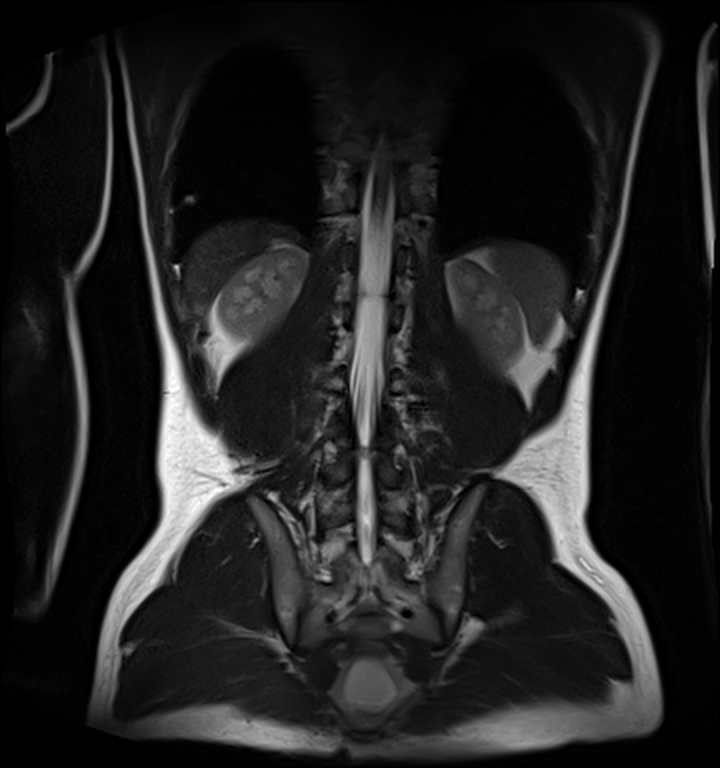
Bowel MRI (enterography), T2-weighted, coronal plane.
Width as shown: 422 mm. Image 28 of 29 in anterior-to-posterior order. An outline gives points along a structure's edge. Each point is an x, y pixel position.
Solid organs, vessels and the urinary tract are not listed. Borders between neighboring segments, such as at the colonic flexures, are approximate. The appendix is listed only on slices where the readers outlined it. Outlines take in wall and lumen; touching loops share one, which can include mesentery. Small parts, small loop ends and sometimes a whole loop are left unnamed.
The rectum is seen at outline 360,654 379,656 399,682 397,701 379,715 346,713 334,699 344,668.